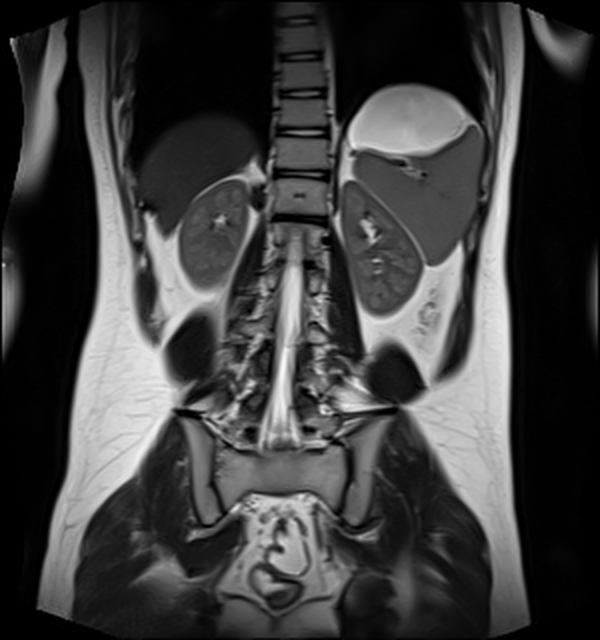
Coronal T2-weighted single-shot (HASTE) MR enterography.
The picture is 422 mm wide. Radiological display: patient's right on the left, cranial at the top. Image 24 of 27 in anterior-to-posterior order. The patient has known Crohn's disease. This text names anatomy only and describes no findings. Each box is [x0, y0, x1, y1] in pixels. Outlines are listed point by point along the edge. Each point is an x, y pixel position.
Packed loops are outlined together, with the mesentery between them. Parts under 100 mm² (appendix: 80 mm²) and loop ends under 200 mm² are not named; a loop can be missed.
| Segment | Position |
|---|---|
| stomach | box [346, 84, 471, 159] |
| sigmoid colon | box [272, 514, 307, 543] |
| rectum | box [246, 542, 311, 611] |